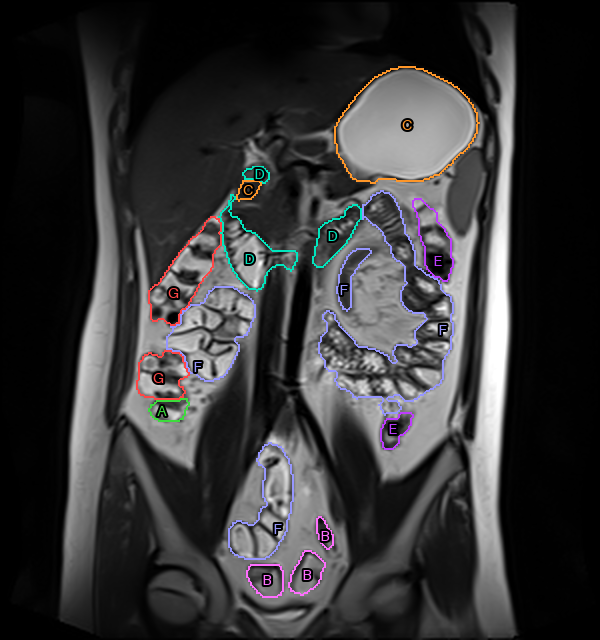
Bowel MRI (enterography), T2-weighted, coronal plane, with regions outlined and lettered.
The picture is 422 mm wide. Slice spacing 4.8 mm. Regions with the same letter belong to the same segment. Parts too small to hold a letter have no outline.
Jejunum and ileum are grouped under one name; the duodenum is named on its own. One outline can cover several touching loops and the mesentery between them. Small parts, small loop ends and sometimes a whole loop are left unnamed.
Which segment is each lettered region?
A: cecum
B: sigmoid colon
C: stomach
D: duodenum
E: descending colon
F: small intestine
G: ascending colon